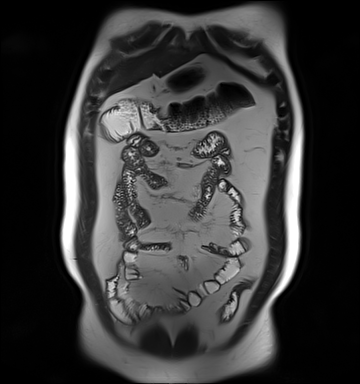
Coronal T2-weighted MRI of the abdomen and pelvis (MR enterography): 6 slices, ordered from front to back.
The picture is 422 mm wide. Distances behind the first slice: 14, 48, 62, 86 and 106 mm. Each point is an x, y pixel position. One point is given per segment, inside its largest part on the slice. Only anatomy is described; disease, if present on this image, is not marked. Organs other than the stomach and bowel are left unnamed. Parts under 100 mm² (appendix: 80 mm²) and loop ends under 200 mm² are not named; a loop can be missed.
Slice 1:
Stomach (183, 80), small intestine (jejunum and ileum) (111, 286), transverse colon (117, 122), sigmoid colon (226, 314).
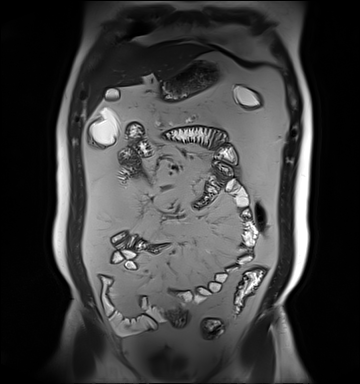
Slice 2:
Stomach (200, 75), small intestine (jejunum and ileum) (248, 234), ascending colon (100, 134), transverse colon (249, 99), descending colon (260, 214), sigmoid colon (250, 282).
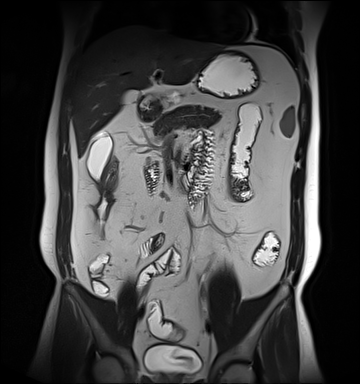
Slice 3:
Stomach (231, 74), duodenum (198, 144), small intestine (jejunum and ileum) (208, 159), cecum (107, 191), ascending colon (97, 160), descending colon (250, 116), sigmoid colon (163, 329).
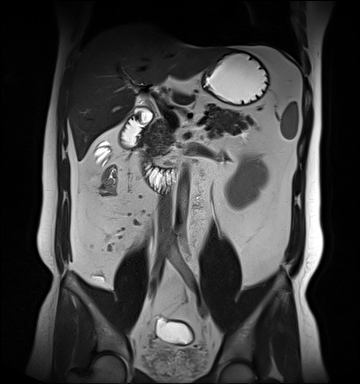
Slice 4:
Stomach (239, 78), duodenum (162, 180), small intestine (jejunum and ileum) (98, 277), cecum (109, 184), ascending colon (103, 151), sigmoid colon (176, 332).
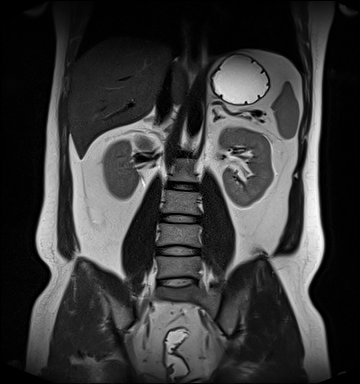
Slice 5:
Stomach (239, 80), sigmoid colon (178, 335), rectum (177, 368).
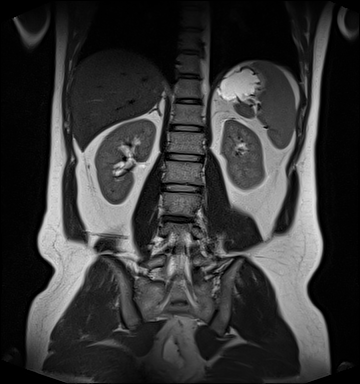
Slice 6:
Stomach (240, 83), rectum (171, 353).
Course from stomach to rectum: stomach (slices 1, 2, 3, 4, 5 and 6); duodenum (slices 3 and 4); small intestine (jejunum and ileum) (slices 1, 2, 3 and 4); cecum (slices 3 and 4); ascending colon (slices 2, 3 and 4); transverse colon (slices 1 and 2); descending colon (slices 2 and 3); sigmoid colon (slices 1, 2, 3, 4 and 5); rectum (slices 5 and 6).